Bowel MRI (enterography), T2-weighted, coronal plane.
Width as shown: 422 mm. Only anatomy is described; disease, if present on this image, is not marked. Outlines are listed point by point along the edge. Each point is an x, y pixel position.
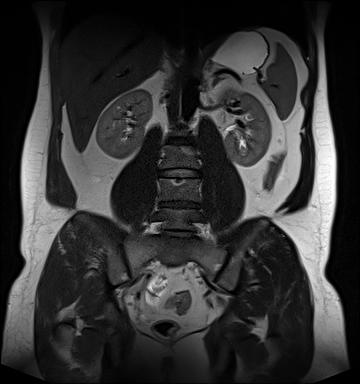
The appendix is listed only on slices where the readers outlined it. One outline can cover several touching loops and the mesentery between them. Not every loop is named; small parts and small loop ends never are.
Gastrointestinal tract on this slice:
- Stomach: outline 241,30 259,32 269,45 269,55 266,61 256,72 249,75 239,75 210,60 210,57 218,46 230,34
- Small intestine (jejunum and ileum): outline 157,275 164,276 167,282 157,302 155,304 149,304 145,301 144,293 148,283
- Descending colon: outline 274,154 284,154 285,158 282,162 272,190 267,192 263,190 261,186 262,175 268,169 269,163 273,160 272,156
- Sigmoid colon: outline 183,290 189,291 191,300 175,307 165,307 165,303 170,297 176,292
- Rectum: outline 161,319 173,320 180,326 175,335 169,340 162,339 151,331 151,325 155,321; outline 190,301 191,301 191,304 186,313 179,315 176,312 176,307 186,304